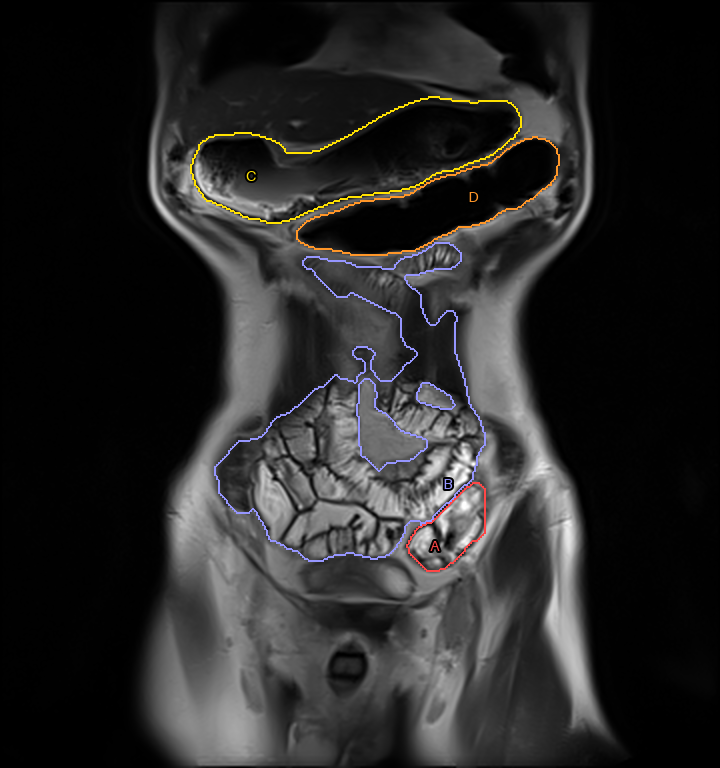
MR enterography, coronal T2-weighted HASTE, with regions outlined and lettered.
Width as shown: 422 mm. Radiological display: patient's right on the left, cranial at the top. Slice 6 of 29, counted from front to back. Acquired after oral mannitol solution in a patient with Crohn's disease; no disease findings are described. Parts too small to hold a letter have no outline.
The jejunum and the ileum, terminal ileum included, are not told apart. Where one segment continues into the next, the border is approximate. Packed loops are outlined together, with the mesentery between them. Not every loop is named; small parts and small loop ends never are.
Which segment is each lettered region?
A: sigmoid colon
B: small intestine
C: stomach
D: transverse colon